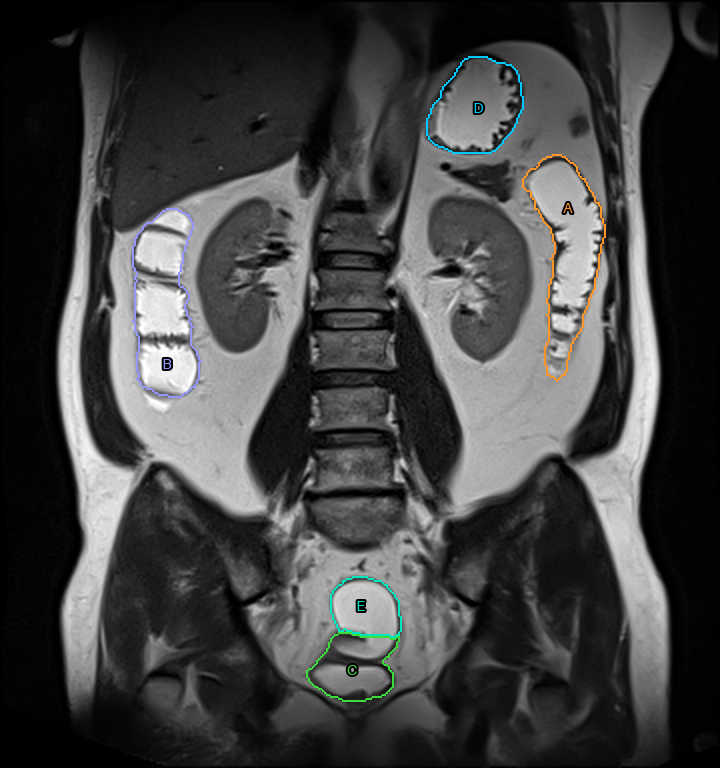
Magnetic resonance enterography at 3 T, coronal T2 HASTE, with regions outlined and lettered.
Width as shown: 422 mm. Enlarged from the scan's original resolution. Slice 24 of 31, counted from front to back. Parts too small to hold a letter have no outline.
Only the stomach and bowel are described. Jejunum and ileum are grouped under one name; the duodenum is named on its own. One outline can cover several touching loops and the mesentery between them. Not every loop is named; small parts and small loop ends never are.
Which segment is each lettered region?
A: descending colon
B: ascending colon
C: rectum
D: stomach
E: sigmoid colon